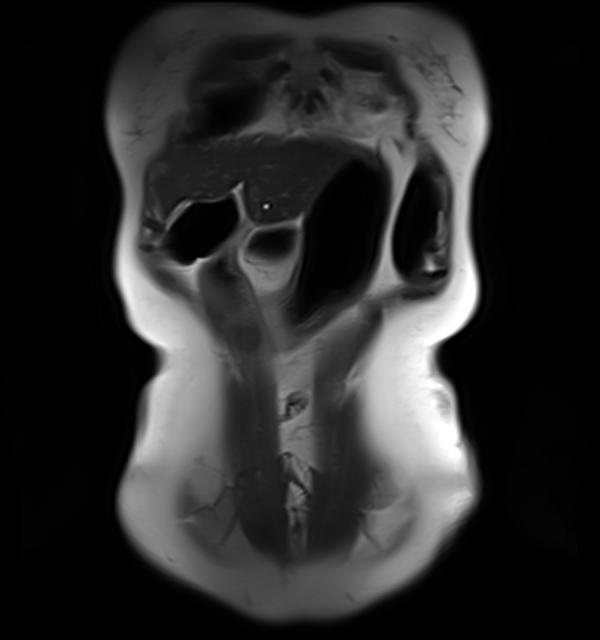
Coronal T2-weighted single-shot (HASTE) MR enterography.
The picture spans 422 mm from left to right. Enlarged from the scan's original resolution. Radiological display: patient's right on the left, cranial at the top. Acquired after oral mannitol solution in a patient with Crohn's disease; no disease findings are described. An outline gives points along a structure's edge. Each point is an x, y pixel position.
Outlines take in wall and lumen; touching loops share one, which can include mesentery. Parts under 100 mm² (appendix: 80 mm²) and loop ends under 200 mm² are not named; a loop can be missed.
Seen on this image: the stomach on both sides of the midline and the transverse colon on both sides of the midline.
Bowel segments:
- Stomach: outline (360, 150) (377, 154) (387, 166) (391, 178) (391, 205) (381, 240) (381, 255) (371, 274) (369, 287) (359, 299) (334, 313) (321, 331) (306, 337) (295, 349) (266, 357) (259, 363) (238, 361) (216, 339) (204, 315) (198, 301) (198, 268) (233, 246) (237, 265) (260, 298) (281, 288) (294, 275) (300, 257) (304, 212) (342, 162)
- Transverse colon: outline (222, 198) (233, 198) (239, 210) (239, 223) (233, 235) (215, 253) (200, 257) (191, 265) (182, 265) (166, 255) (162, 240) (182, 208) (194, 200); outline (270, 226) (287, 226) (297, 230) (293, 251) (285, 259) (271, 265) (246, 263) (244, 250) (248, 245) (248, 238) (258, 230) (267, 230); outline (418, 154) (427, 160) (441, 192) (437, 231) (415, 263) (398, 271) (392, 259) (392, 230) (408, 185) (408, 174)